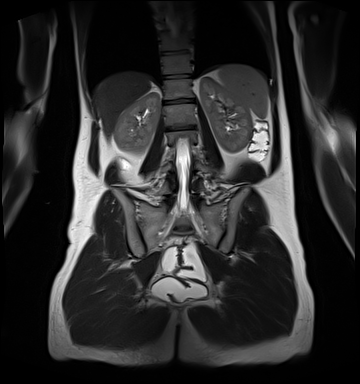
Coronal T2-weighted single-shot (HASTE) MR enterography.
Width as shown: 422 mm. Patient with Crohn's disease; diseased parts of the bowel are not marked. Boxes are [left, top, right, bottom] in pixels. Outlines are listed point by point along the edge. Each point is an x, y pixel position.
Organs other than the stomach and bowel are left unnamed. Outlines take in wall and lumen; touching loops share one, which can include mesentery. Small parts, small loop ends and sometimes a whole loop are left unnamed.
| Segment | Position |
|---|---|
| ascending colon | box [117, 157, 131, 172] |
| descending colon | box [247, 119, 269, 161] |
| sigmoid colon | box [160, 242, 204, 273] |
| rectum | box [150, 267, 209, 303] |